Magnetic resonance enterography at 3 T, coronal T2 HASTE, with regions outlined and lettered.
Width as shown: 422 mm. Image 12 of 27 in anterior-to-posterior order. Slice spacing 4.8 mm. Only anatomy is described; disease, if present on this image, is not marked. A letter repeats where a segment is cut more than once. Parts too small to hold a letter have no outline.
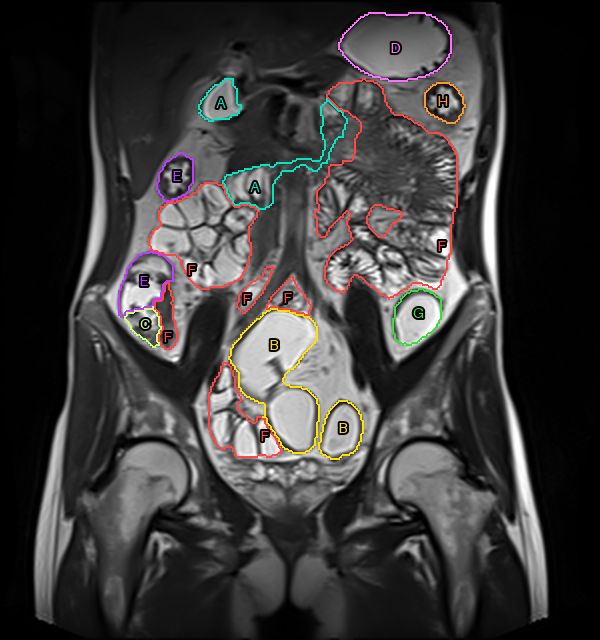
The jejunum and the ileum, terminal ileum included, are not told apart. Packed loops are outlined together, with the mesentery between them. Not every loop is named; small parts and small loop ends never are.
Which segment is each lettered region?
A: duodenum
B: sigmoid colon
C: cecum
D: stomach
E: ascending colon
F: small bowel
G: descending colon
H: transverse colon